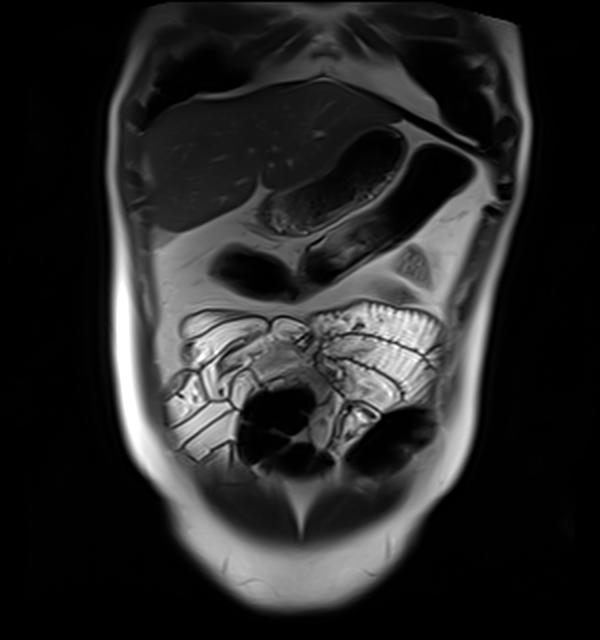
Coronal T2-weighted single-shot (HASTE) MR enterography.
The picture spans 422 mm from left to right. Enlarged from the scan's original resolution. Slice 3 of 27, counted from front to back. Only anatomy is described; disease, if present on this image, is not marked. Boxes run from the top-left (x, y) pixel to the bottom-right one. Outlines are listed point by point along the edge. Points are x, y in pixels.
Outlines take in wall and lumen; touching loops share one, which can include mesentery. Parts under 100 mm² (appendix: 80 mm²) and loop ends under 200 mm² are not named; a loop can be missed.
This slice shows the stomach, the jejunum/ileum on both sides of the midline, the transverse colon on both sides of the midline and the sigmoid colon on both sides of the midline.
Stomach and bowel:
- Stomach: outline 378,124 397,128 407,140 407,153 393,179 375,199 359,209 348,211 325,229 303,237 274,235 260,225 256,212 268,194 307,180 330,161 350,134
- Jejunum/ileum: outline 378,278 399,282 423,302 392,303 392,306 419,308 441,322 443,365 437,374 431,399 419,403 394,399 375,418 373,429 365,437 343,453 336,451 334,457 312,443 308,435 308,424 320,403 320,394 325,398 330,386 323,375 296,355 289,343 276,341 253,362 257,379 265,385 243,398 235,422 235,453 247,465 210,469 192,461 176,447 172,432 166,425 164,402 172,393 174,374 184,367 180,352 186,342 178,333 184,316 204,308 221,308 257,314 268,320 280,314 305,320 312,312 347,306 360,298 383,302 366,283; box (402, 244) to (431, 289)
- Transverse colon: outline 422,144 443,144 461,152 473,162 475,175 463,193 448,201 421,229 397,247 372,257 337,283 297,303 250,299 234,293 208,275 212,258 228,244 241,244 250,250 277,256 290,268 295,268 310,242 317,240 334,224 377,204 396,185 410,156
- Sigmoid colon: outline 288,384 311,386 315,398 311,419 295,439 319,446 333,460 331,471 313,479 264,473 257,465 244,463 236,453 236,422 250,394 256,390 271,392; outline 406,406 425,406 431,410 435,422 433,443 385,477 352,477 344,465 344,452 374,429 380,414